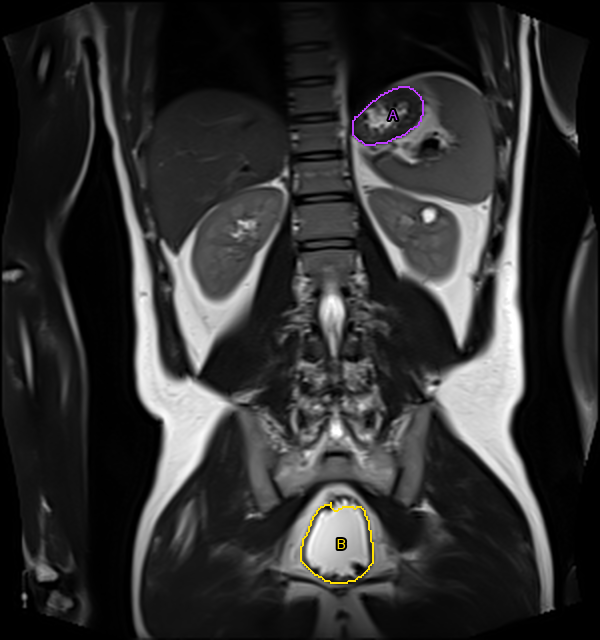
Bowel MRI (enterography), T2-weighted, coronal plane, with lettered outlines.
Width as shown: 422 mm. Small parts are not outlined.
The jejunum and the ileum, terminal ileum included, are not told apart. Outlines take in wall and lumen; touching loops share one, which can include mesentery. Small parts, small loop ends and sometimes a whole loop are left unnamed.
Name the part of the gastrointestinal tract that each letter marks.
A: stomach
B: rectum